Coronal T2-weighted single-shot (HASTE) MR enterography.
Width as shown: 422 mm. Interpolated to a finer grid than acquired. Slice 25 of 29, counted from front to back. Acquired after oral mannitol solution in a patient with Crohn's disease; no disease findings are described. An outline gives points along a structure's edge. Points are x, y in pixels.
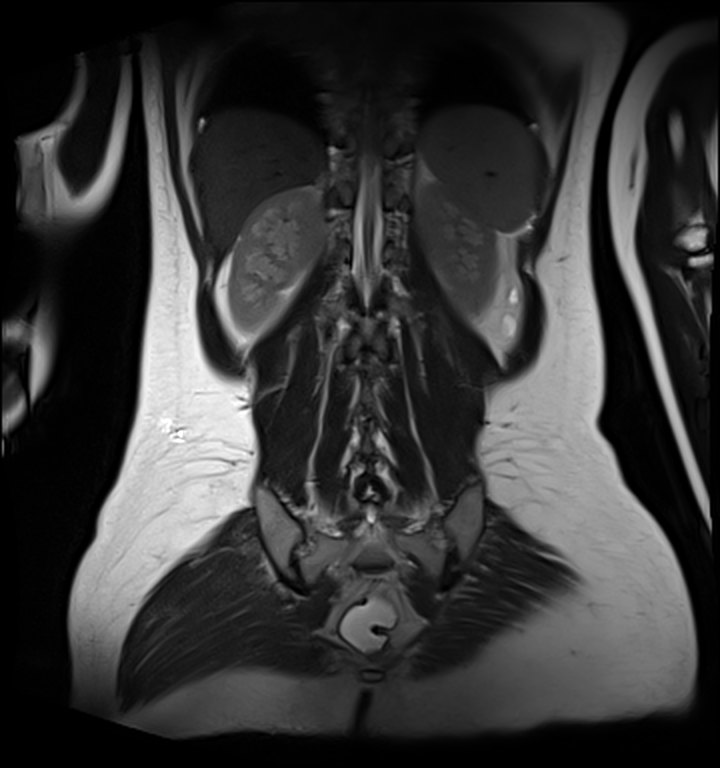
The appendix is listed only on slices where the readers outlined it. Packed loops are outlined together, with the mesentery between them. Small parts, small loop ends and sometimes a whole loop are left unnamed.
This slice shows the rectum.
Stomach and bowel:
- Rectum: outline 368,592 387,596 399,614 399,621 389,634 389,643 379,653 371,655 356,651 336,633 340,614